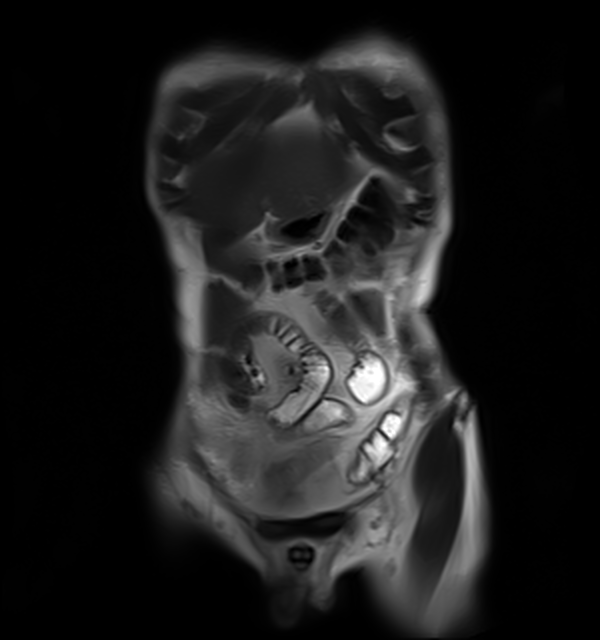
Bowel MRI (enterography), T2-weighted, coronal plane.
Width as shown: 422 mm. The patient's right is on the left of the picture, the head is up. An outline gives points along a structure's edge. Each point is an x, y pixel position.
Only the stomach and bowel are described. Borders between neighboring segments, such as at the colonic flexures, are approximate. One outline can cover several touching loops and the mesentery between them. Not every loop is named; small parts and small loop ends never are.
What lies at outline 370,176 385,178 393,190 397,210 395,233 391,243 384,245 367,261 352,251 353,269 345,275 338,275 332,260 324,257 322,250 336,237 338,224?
Transverse colon.
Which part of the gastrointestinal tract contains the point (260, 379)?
Jejunum/ileum.
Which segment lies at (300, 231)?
Stomach.
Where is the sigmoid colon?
Outline 404,396 411,400 409,425 395,442 393,457 367,485 358,487 348,483 346,472 356,459 358,444 378,423 380,416.
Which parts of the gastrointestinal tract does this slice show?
This slice shows the stomach, the jejunum/ileum on both sides, the transverse colon and the sigmoid colon on the left side.